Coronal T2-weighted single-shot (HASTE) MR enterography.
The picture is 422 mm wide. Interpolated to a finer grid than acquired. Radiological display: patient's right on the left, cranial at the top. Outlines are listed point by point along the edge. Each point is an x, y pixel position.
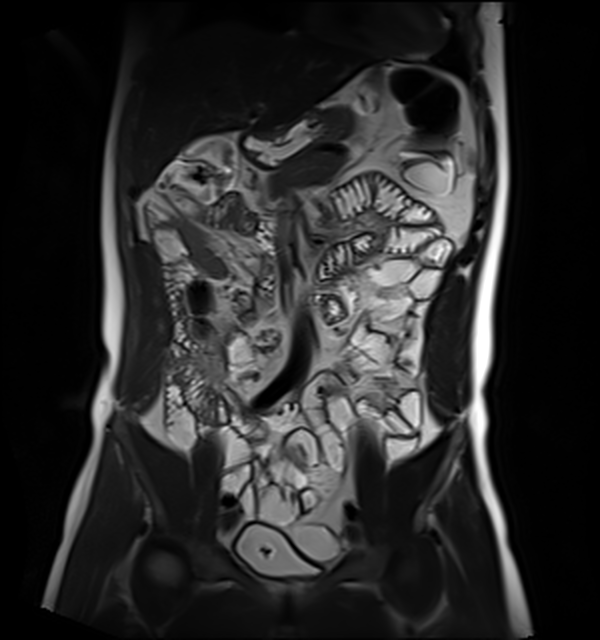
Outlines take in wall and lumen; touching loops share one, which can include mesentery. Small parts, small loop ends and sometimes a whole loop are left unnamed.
The stomach is seen at outline (330, 106) (347, 106) (353, 110) (353, 131) (345, 139) (314, 141) (269, 171) (252, 165) (238, 149) (238, 136) (242, 132) (252, 128) (279, 130) (310, 110).
The small intestine (jejunum and ileum) lies at outline (366, 170) (383, 172) (412, 198) (433, 208) (445, 226) (445, 235) (455, 244) (441, 287) (433, 296) (423, 320) (425, 341) (419, 377) (416, 379) (405, 369) (385, 366) (398, 388) (423, 392) (421, 427) (411, 437) (398, 437) (371, 415) (369, 419) (360, 419) (343, 440) (345, 465) (339, 473) (324, 463) (326, 454) (323, 449) (320, 453) (320, 440) (313, 429) (294, 427) (287, 433) (270, 431) (265, 441) (271, 446) (273, 455) (289, 458) (307, 476) (309, 485) (297, 492) (301, 504) (299, 519) (289, 525) (266, 525) (257, 517) (244, 515) (238, 500) (220, 489) (222, 444) (215, 433) (200, 437) (183, 449) (172, 445) (164, 433) (162, 418) (170, 318) (162, 289) (162, 266) (144, 221) (144, 208) (151, 202) (165, 208) (174, 218) (183, 216) (188, 222) (193, 222) (202, 208) (213, 204) (226, 192) (237, 190) (250, 210) (275, 222) (273, 255) (268, 255) (253, 237) (200, 225) (207, 232) (209, 247) (223, 260) (229, 273) (225, 279) (206, 277) (211, 285) (207, 281) (190, 281) (181, 292) (189, 339) (205, 352) (199, 358) (199, 367) (213, 382) (209, 386) (211, 392) (226, 375) (224, 360) (218, 351) (220, 338) (214, 328) (225, 334) (236, 323) (232, 294) (236, 290) (249, 292) (264, 266) (271, 268) (275, 278) (271, 299) (258, 301) (255, 321) (241, 326) (255, 346) (259, 379) (246, 381) (236, 385) (235, 391) (231, 390) (233, 397) (243, 404) (247, 421) (251, 422) (258, 419) (254, 414) (279, 414) (286, 402) (291, 404) (300, 397) (304, 386) (316, 372) (335, 370) (336, 364) (344, 361) (348, 336) (374, 298) (399, 296) (406, 291) (401, 281) (395, 287) (378, 287) (366, 275) (364, 268) (368, 264) (364, 263) (339, 280) (340, 286) (347, 286) (357, 294) (351, 313) (343, 321) (326, 325) (320, 308) (312, 301) (316, 292) (328, 291) (316, 281) (316, 266) (324, 250) (358, 232) (381, 230) (388, 225) (371, 209) (349, 221) (342, 221) (330, 205) (328, 194) (338, 184), minus the area inside outline (378, 256) (383, 256) (383, 257) (382, 257) (379, 261) (374, 261) (373, 263) (368, 263) (372, 258) (377, 258), outline (396, 320) (401, 320) (401, 327) (393, 333) (378, 331) (372, 327) (374, 322) (387, 324) and outline (370, 372) (375, 376) (373, 378) (375, 385) (383, 391) (381, 393) (364, 393) (352, 399) (346, 393) (348, 386) (357, 384) (364, 374).
Cecum: outline (208, 352) (217, 354) (223, 364) (221, 373) (215, 377) (206, 375) (200, 367) (202, 356).
The ascending colon lies at outline (190, 282) (207, 282) (213, 290) (213, 307) (205, 317) (217, 332) (217, 351) (206, 353) (190, 339) (186, 323) (188, 312) (182, 305) (182, 292).
The transverse colon appears in 2 parts: outline (210, 136) (223, 136) (235, 144) (239, 154) (239, 177) (237, 183) (213, 203) (191, 217) (184, 217) (168, 207) (168, 202) (154, 191) (156, 180) (170, 160) (194, 142); outline (400, 66) (425, 68) (451, 80) (459, 91) (450, 87) (439, 95) (410, 107) (404, 113) (404, 108) (392, 97) (384, 83) (377, 109) (367, 115) (360, 115) (352, 104) (358, 97) (358, 86) (366, 74) (372, 70) (383, 70) (387, 74).
Descending colon, 2 separate parts: outline (424, 428) (419, 434) (421, 445) (409, 457) (390, 459) (382, 453) (380, 438) (384, 434) (411, 438); outline (450, 88) (455, 88) (461, 96) (459, 133) (453, 142) (457, 175) (455, 185) (447, 195) (432, 195) (410, 187) (400, 175) (398, 152) (410, 141) (404, 114).
Sigmoid colon, 3 separate parts: outline (294, 428) (309, 428) (319, 440) (317, 461) (307, 471) (302, 471) (289, 457) (282, 455) (284, 436); outline (306, 522) (327, 524) (339, 536) (341, 553) (333, 561) (316, 563) (304, 557) (292, 545) (290, 528); outline (306, 486) (313, 486) (319, 492) (319, 503) (309, 515) (302, 511) (298, 495).